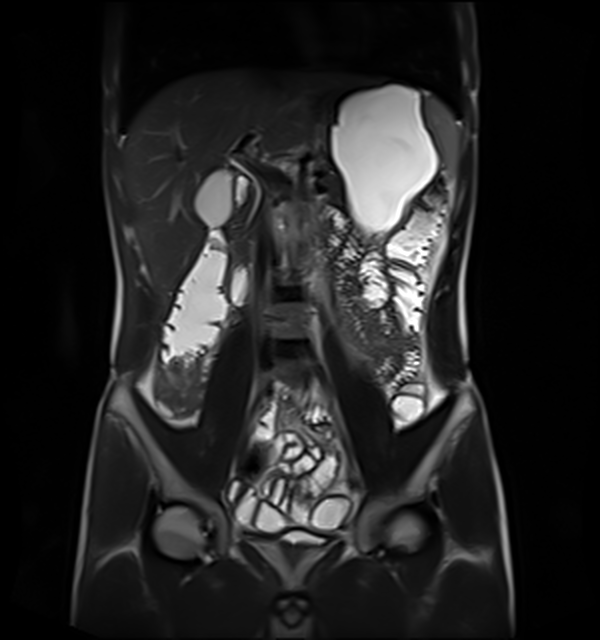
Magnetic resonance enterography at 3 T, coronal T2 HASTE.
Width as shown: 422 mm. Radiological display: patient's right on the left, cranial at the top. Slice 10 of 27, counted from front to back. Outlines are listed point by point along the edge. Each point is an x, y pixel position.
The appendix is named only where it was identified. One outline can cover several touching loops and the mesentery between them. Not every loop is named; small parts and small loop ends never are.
Bowel segments:
- Stomach: outline 384,82 403,82 421,92 425,125 441,154 441,167 433,183 421,192 395,229 381,239 362,241 344,213 342,180 328,155 328,126 334,119 334,108 340,96 356,88
- Duodenum: outline 242,260 251,262 249,297 243,307 234,307 226,295 226,274 234,262; outline 238,172 247,174 253,180 253,187 247,203 236,209 232,201 232,178; outline 322,202 333,204 341,212 347,228 341,238 341,245 331,255 322,253 316,247 316,240 326,227 318,219 318,208
- Small intestine: outline 276,382 283,382 301,392 310,404 321,404 329,410 335,432 333,445 339,452 339,471 331,487 311,506 307,523 288,525 277,533 266,533 236,521 226,501 226,488 236,474 257,488 270,471 268,450 256,443 252,434 260,414 274,397, not counting the area inside outline 280,408 287,408 288,410 297,412 301,423 304,426 307,426 314,434 317,434 323,440 323,443 320,443 313,437 308,437 306,439 293,429 278,431 278,414 280,413; outline 344,214 353,233 362,242 375,244 383,250 389,262 387,273 393,278 393,301 397,311 410,330 419,332 419,373 415,379 402,383 393,395 376,381 370,358 358,347 352,333 352,322 332,287 328,256 342,245 348,229
- Appendix: outline 172,390 175,395 161,403 177,415 175,417 162,417 156,411 156,398 162,392 171,392
- Cecum: outline 156,360 174,370 199,372 197,407 187,419 178,419 178,414 162,403 176,395 173,389 162,391 154,397 156,382 152,377 152,370 156,367
- Ascending colon: outline 214,228 223,234 227,246 229,259 223,289 231,311 221,324 215,345 197,364 199,371 174,369 158,359 162,324 180,282 194,265
- Transverse colon: outline 438,180 447,190 447,211 429,257 413,270 425,288 419,329 414,331 406,325 394,301 394,278 388,273 390,260 384,255 384,244 388,236 406,221 422,192
- Descending colon: outline 414,380 423,380 427,386 425,413 404,413 390,409 392,396 404,384
- Sigmoid colon: outline 254,448 259,448 265,454 265,473 252,483 242,479 240,470 244,458; outline 328,494 349,496 353,509 343,527 335,531 318,531 308,523 308,514 312,506; outline 390,410 395,410 396,412 403,412 404,414 423,414 423,415 417,421 414,421 413,423 410,423 409,425 406,425 405,427 402,427 400,429 399,427 394,427 394,422 392,421 392,412